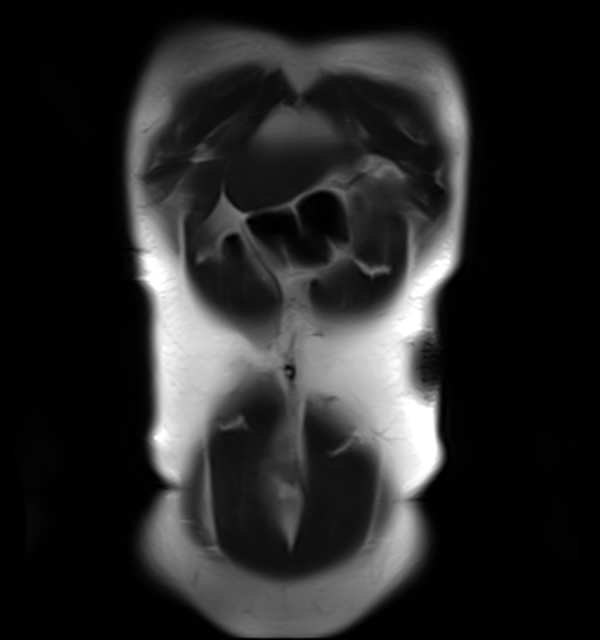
Coronal T2-weighted single-shot (HASTE) MR enterography.
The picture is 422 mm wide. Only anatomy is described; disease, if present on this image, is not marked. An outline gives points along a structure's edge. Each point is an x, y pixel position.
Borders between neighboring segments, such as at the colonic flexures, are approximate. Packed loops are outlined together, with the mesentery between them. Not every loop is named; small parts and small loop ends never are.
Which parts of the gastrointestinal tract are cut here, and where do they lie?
The slice passes through the transverse colon on both sides of the midline.
The transverse colon lies at outline 314,190 331,190 341,198 347,222 347,241 330,243 329,259 323,265 298,265 285,253 283,259 278,259 254,239 246,227 246,218 266,210 293,210 302,196.